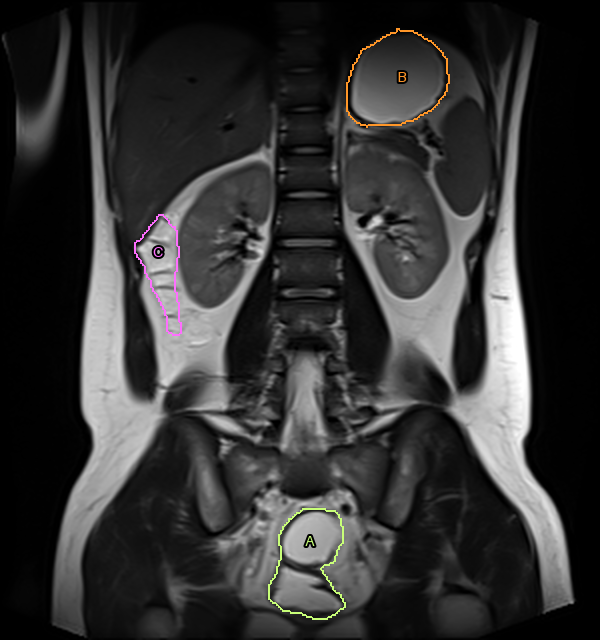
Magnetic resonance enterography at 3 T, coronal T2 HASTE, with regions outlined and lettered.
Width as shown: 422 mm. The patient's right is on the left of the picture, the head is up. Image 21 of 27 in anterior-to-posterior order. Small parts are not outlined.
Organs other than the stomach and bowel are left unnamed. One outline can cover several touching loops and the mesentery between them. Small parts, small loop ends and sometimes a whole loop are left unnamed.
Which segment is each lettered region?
A: rectum
B: stomach
C: ascending colon